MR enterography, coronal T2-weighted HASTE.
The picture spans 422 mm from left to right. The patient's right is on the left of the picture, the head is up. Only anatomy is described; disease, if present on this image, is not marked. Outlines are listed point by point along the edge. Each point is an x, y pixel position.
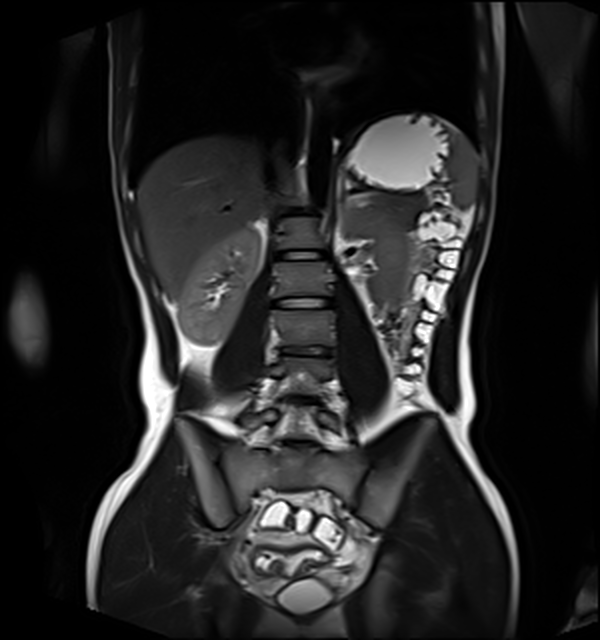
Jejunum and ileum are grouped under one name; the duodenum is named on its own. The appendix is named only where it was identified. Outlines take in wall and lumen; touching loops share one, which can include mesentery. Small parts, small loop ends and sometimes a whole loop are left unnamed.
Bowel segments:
- Stomach: outline 396,112 431,114 449,130 451,153 445,162 443,175 415,193 392,193 366,187 352,179 342,167 342,156 356,134 366,124
- Small intestine (jejunum and ileum): outline 260,544 269,544 274,548 317,544 333,561 314,563 313,567 291,577 282,577 277,573 271,577 262,577 248,565 250,550; outline 366,302 371,302 382,312 395,312 402,306 411,310 409,341 393,357 370,323; outline 410,242 415,242 425,250 427,265 419,270 409,297 402,299 406,293 410,277 410,250 408,249
- Descending colon: outline 438,188 445,188 451,194 451,203 463,226 463,247 443,309 433,324 415,401 408,403 392,389 392,378 398,375 396,366 404,363 412,324 420,315 420,304 412,299 414,282 420,270 432,259 426,246 416,237 416,216 430,205 430,192
- Sigmoid colon: outline 272,498 287,498 298,506 307,506 337,520 355,538 355,567 349,573 344,573 345,569 336,569 334,556 317,537 295,531 278,533 275,529 258,529 258,512
- Rectum: outline 296,578 325,580 335,588 335,601 313,615 298,617 286,613 274,601 274,594